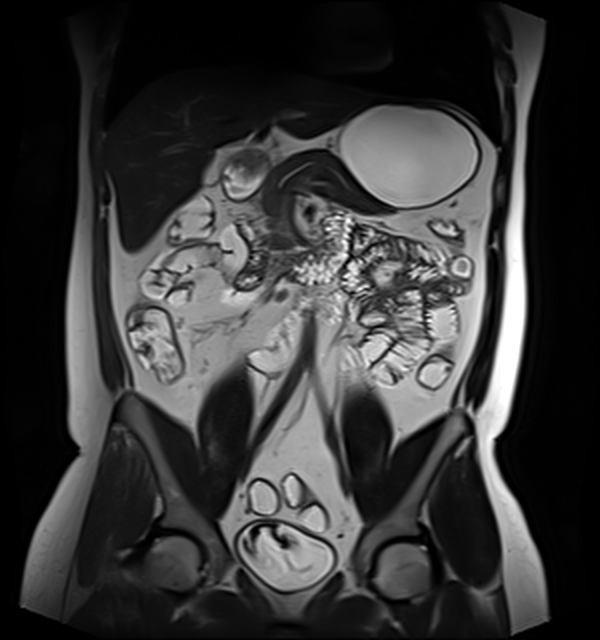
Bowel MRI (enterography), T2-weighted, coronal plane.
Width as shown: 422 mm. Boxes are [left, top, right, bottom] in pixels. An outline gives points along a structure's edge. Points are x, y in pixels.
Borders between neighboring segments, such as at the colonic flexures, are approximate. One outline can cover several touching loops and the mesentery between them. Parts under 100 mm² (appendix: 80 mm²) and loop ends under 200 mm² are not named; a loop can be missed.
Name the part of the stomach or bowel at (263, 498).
Sigmoid colon.
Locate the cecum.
Outline 170,316 173,318 175,339 179,342 179,349 185,358 185,373 177,381 164,385 158,381 151,369 144,369 136,361 128,344 139,346 148,338 169,336 174,331.
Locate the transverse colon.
Box [166, 194, 215, 233].
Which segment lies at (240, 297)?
Small intestine.
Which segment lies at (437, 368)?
Descending colon.
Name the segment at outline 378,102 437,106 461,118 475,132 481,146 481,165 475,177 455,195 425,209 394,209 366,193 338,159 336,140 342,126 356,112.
Stomach.
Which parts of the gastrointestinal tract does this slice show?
This slice shows the stomach on both sides, the duodenum on both sides, the small intestine on both sides, the cecum on the right side, the ascending colon on the right side, the transverse colon on the right side, the descending colon on the left side and the sigmoid colon.